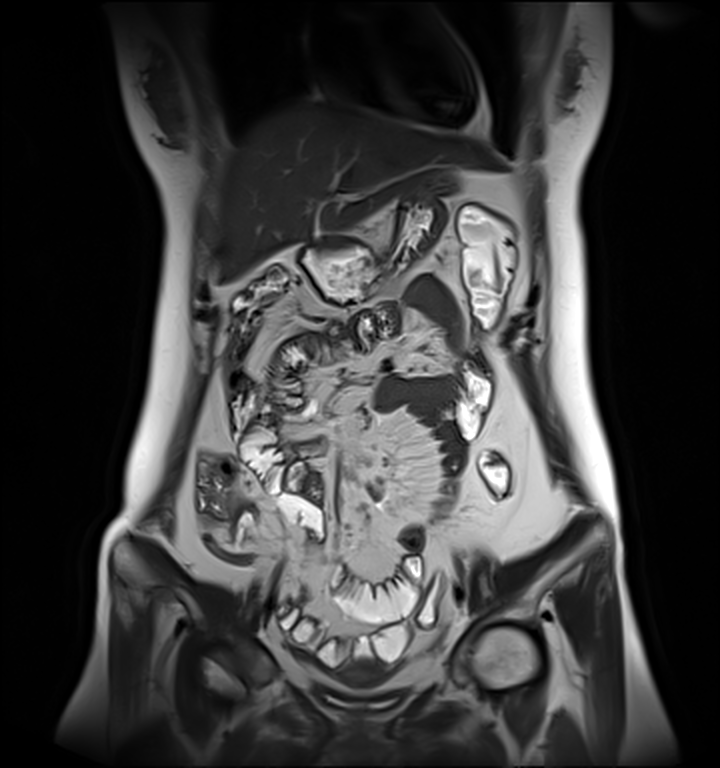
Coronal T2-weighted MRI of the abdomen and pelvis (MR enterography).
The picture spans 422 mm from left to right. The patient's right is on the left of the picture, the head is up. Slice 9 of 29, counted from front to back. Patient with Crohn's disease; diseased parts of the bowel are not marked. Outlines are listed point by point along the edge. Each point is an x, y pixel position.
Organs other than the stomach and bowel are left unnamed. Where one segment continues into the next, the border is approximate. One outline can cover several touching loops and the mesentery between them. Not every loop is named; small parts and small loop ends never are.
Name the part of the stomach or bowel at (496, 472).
Descending colon.
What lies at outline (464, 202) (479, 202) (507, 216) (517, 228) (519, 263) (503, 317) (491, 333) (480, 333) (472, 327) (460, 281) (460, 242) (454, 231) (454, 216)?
Transverse colon.
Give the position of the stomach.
Outline (428, 170) (451, 174) (459, 182) (459, 191) (443, 198) (449, 217) (435, 245) (405, 273) (390, 277) (383, 291) (365, 303) (338, 307) (322, 301) (296, 265) (296, 250) (324, 236) (357, 236) (378, 256) (391, 250) (396, 204).
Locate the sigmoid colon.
Outline (436, 570) (445, 576) (439, 617) (435, 627) (420, 629) (414, 623) (414, 614).
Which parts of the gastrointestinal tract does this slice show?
This slice shows the stomach on both sides of the midline, the small intestine on both sides of the midline, the appendix to the right of the midline, the cecum to the right of the midline, the ascending colon to the right of the midline, the transverse colon on both sides of the midline, the descending colon to the left of the midline and the sigmoid colon to the left of the midline.